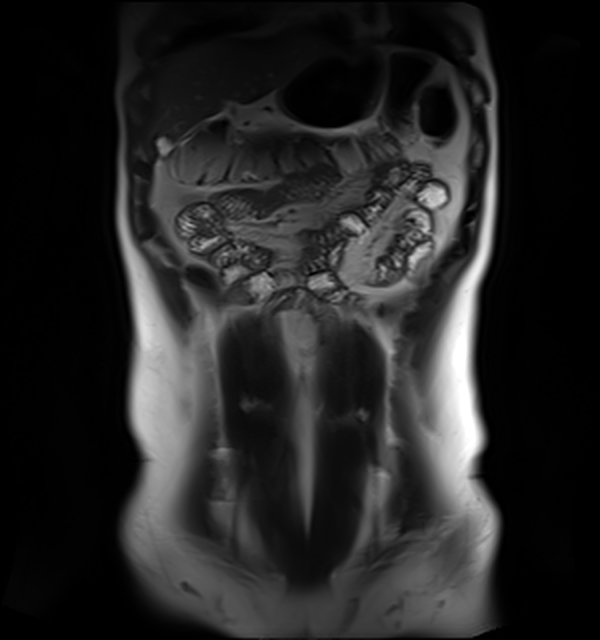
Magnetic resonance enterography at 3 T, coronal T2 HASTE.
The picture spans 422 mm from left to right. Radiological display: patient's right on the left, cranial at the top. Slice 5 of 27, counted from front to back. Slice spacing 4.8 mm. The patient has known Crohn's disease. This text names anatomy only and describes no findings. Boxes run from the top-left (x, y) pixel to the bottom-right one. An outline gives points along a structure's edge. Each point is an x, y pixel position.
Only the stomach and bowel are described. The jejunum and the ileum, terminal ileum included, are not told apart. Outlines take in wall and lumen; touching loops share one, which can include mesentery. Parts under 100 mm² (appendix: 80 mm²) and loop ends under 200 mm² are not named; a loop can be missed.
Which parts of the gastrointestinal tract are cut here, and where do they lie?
The slice passes through the stomach, the small intestine on both sides of the midline, the transverse colon on both sides of the midline and the descending colon on the patient's left.
The stomach occupies box (276, 46) to (387, 127).
The small intestine appears in 2 parts: outline 300,170 333,170 341,174 341,183 313,203 288,201 277,211 253,221 227,220 230,232 262,248 275,250 271,271 277,278 277,289 275,297 269,301 254,303 248,299 242,293 241,281 220,285 216,270 203,257 190,255 184,242 176,237 172,218 182,204 211,202 212,190 251,190 267,194 276,187 276,182; outline 402,158 408,162 425,162 431,168 431,175 441,178 451,188 451,201 431,212 435,224 431,236 435,242 433,251 415,269 402,271 395,281 385,285 374,281 374,266 378,258 384,255 398,234 410,227 402,212 416,207 412,201 416,188 400,191 367,231 357,237 347,236 337,265 331,266 337,283 353,290 359,301 322,303 298,285 302,266 316,251 316,232 328,224 335,224 340,212 355,212 363,206 366,192 374,187 372,180 380,166.
Transverse colon: outline 394,50 427,54 437,60 435,69 417,90 417,141 405,155 377,167 362,169 357,175 342,175 333,169 300,169 291,175 276,175 267,181 252,181 247,185 194,183 176,179 170,173 170,152 178,140 188,128 212,116 229,116 232,128 267,126 306,134 353,132 377,124 390,85 388,58.
The descending colon is seen at box (420, 74) to (457, 147).